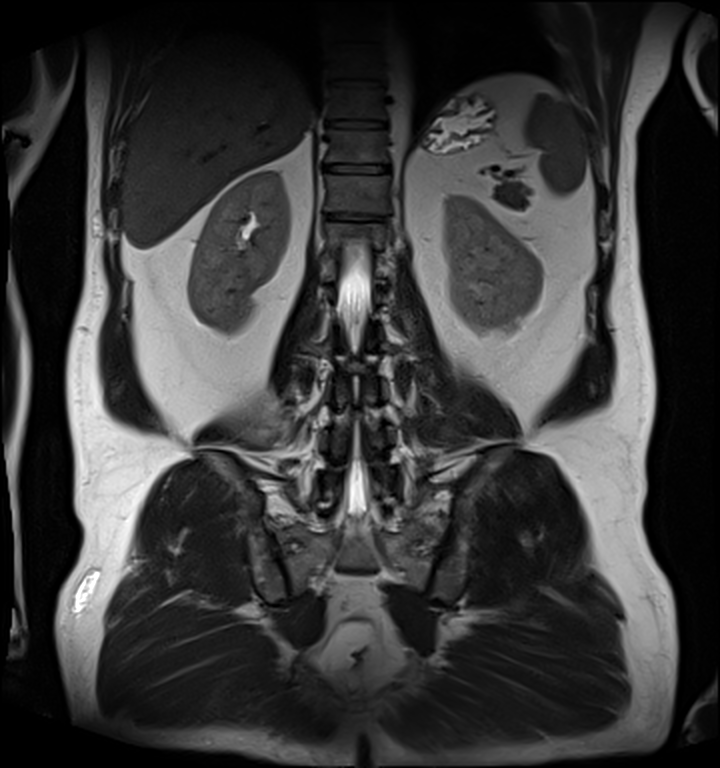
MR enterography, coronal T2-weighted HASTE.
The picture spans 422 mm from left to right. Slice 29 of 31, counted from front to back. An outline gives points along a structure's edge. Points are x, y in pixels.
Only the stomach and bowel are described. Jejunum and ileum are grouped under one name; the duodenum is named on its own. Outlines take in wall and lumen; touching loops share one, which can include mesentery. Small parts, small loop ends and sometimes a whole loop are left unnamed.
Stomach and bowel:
- Stomach: outline 472,92 483,94 495,106 495,131 485,141 449,157 424,151 420,140 440,108 452,96 465,98
- Rectum: outline 350,614 367,616 375,624 375,635 361,654 363,663 345,673 330,673 316,667 310,661 310,652 318,644 323,644 332,628